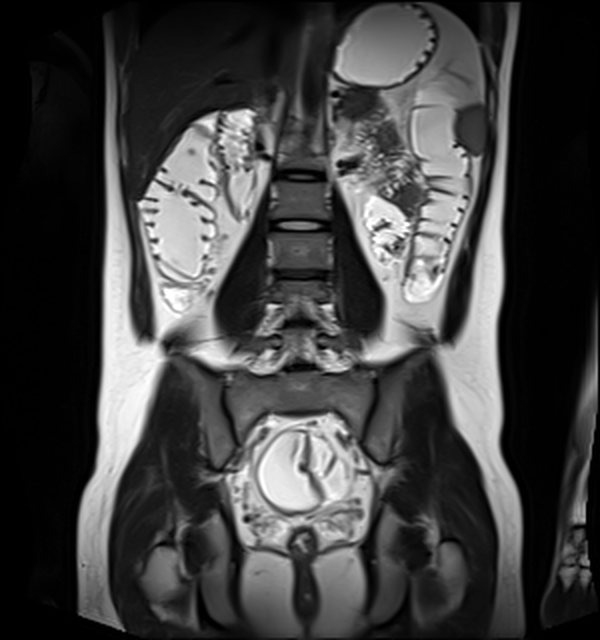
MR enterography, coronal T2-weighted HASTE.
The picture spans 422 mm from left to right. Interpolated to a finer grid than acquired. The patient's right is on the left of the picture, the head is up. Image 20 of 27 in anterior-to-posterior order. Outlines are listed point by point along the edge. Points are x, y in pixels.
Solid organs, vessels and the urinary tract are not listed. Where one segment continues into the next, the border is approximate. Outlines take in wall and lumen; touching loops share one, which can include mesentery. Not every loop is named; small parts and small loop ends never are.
The slice passes through the stomach to the left of the midline, the duodenum to the right of the midline, the jejunum/ileum to the left of the midline, the cecum to the right of the midline, the ascending colon to the right of the midline, the transverse colon to the right of the midline, the descending colon to the left of the midline, the sigmoid colon and the rectum.
The stomach occupies outline 372,2 419,2 435,20 439,32 437,47 429,63 407,83 391,89 346,85 330,73 332,48 344,26 358,10.
The duodenum lies at outline 230,106 251,106 259,114 251,134 251,159 257,185 255,201 247,219 232,217 224,199 220,170 212,155 216,116.
The jejunum/ileum occupies outline 378,104 391,116 389,121 395,126 397,141 409,154 421,188 421,201 413,214 407,251 393,263 382,263 374,255 370,234 362,221 362,204 368,194 373,196 378,191 376,186 384,176 376,169 364,177 364,152 354,139 354,124.
The cecum is seen at outline 202,280 209,283 203,288 201,295 187,306 187,313 176,313 162,301 162,288 158,285 160,282 195,286.
Ascending colon: outline 186,128 204,138 211,138 211,155 219,170 217,197 213,202 217,235 211,242 205,275 191,283 172,283 164,281 156,269 136,204 144,195 160,160.
Transverse colon: outline 208,114 215,116 215,129 211,137 204,137 188,127 196,118.
The descending colon lies at outline 448,62 463,64 473,74 469,89 463,95 455,96 455,135 471,160 471,193 463,219 455,230 439,289 429,301 412,305 402,299 400,280 410,251 418,208 426,191 426,180 418,171 416,158 408,145 408,116 416,90 429,84.
The sigmoid colon lies at outline 294,424 317,426 335,455 347,462 353,474 353,487 345,499 328,499 316,487 316,478 306,465 305,451 298,449 262,455 276,434.
The rectum occupies outline 298,450 305,452 305,465 315,478 315,487 323,494 323,501 313,511 286,515 268,505 260,495 256,485 256,464 260,456.